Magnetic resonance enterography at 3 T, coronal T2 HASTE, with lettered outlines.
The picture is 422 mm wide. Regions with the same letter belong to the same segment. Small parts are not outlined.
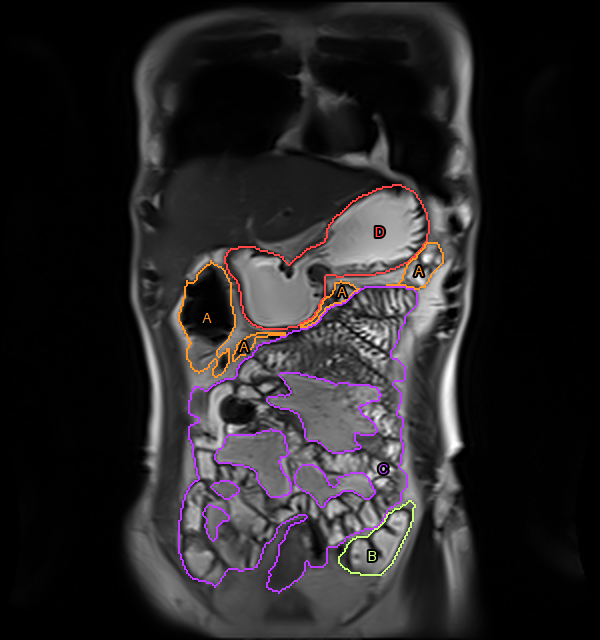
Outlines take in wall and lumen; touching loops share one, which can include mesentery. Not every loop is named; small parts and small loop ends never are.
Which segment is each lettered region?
A: transverse colon
B: sigmoid colon
C: jejunum/ileum
D: stomach